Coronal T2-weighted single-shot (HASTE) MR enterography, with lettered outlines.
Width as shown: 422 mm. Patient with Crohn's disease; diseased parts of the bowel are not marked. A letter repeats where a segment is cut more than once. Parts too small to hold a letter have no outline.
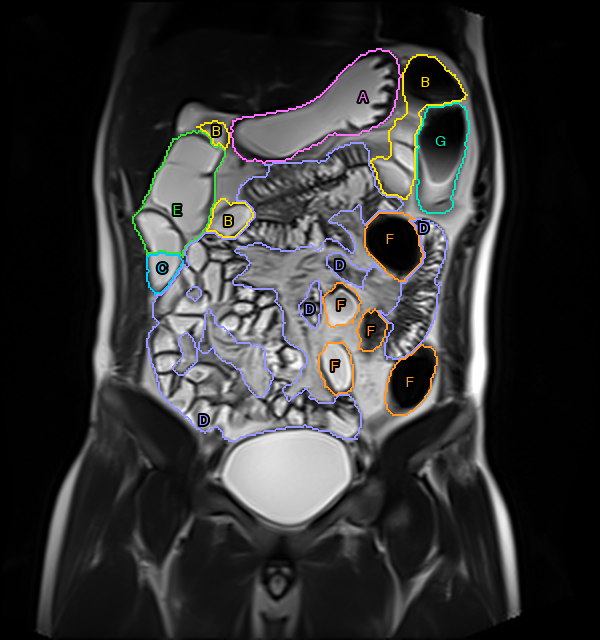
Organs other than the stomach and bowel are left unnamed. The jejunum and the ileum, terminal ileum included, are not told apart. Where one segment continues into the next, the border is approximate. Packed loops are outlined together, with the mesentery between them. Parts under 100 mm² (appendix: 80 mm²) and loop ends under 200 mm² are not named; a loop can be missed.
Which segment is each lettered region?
A: stomach
B: transverse colon
C: cecum
D: small intestine
E: ascending colon
F: sigmoid colon
G: descending colon